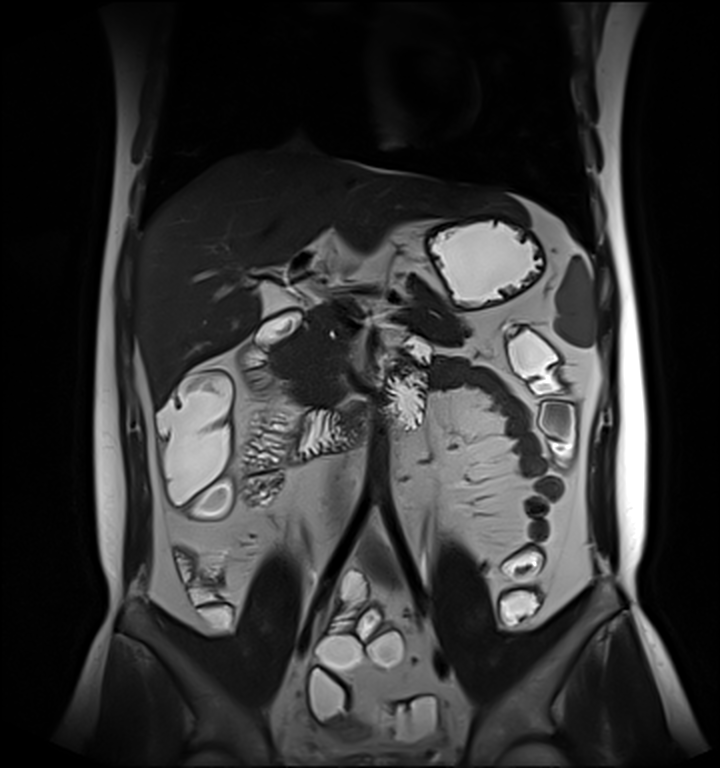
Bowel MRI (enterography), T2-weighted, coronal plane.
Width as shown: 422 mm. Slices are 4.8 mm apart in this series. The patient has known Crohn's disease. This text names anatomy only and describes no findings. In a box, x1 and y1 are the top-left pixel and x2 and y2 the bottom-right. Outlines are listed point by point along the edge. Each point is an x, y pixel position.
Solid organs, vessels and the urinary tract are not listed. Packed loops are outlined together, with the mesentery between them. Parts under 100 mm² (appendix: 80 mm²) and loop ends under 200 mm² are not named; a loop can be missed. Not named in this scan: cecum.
Seen on this image: the stomach on the patient's left, the duodenum on both sides of the midline, the small bowel on both sides of the midline, the ascending colon on the patient's right, the descending colon on the patient's left, the sigmoid colon and the rectum.
Bowel segments:
- Stomach: box x1=422 y1=216 x2=547 y2=311
- Duodenum: outline 290,306 301,308 305,319 297,333 280,341 271,350 269,363 283,382 283,389 277,397 264,399 244,381 236,363 236,352 252,337 260,322; outline 410,332 423,336 433,346 433,357 423,369 418,369 413,363 404,363 393,370 383,390 389,399 381,406 393,416 393,423 376,421 365,439 349,451 320,455 305,463 292,463 290,450 300,416 314,406 345,408 350,402 371,400 380,391 380,384 374,379 378,358 397,348
- Small bowel: outline 174,544 195,550 202,568 211,566 223,554 225,585 221,593 235,608 235,621 229,633 210,633 198,617 172,563 170,548; box x1=240 y1=412 x2=303 y2=507; outline 348,568 357,568 367,576 371,586 369,599 383,606 385,617 405,636 405,659 393,669 378,669 364,661 353,671 338,675 321,663 314,663 312,648 326,629 338,580; outline 434,354 461,356 472,364 491,368 529,408 531,427 565,484 563,495 549,510 551,535 543,542 547,563 537,575 512,579 502,575 498,567 510,552 528,541 528,518 522,504 534,492 532,480 518,473 512,442 504,435 504,418 490,409 490,398 471,387 430,391 421,414 423,421 413,429 400,427 382,407 390,399 384,390 394,370 413,364 421,372
- Ascending colon: box x1=152 y1=368 x2=235 y2=521
- Descending colon: box x1=496 y1=584 x2=545 y2=625; outline 506,320 529,324 563,358 561,375 581,408 579,451 575,465 567,473 554,469 546,440 536,425 538,398 510,371 506,361 500,331 500,324
- Sigmoid colon: outline 314,664 323,666 345,682 351,695 316,697 306,701 306,672; box x1=386 y1=694 x2=439 y2=745
- Rectum: box x1=306 y1=696 x2=371 y2=741